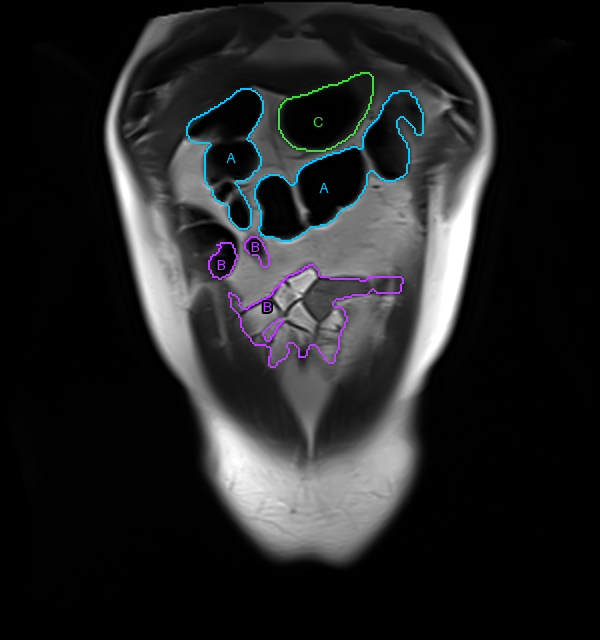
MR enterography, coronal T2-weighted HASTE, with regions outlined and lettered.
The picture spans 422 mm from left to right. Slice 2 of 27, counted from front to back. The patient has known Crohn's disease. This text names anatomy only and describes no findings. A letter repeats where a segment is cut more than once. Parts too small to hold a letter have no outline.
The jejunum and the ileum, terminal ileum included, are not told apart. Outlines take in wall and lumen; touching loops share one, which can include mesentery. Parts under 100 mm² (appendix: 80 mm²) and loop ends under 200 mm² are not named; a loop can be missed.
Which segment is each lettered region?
A: transverse colon
B: small intestine (jejunum and ileum)
C: stomach